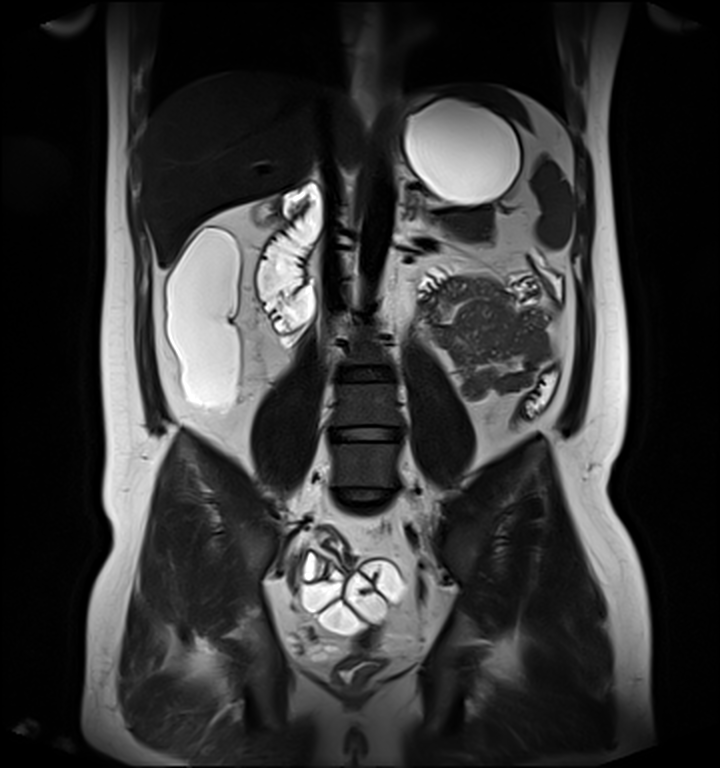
Magnetic resonance enterography at 3 T, coronal T2 HASTE.
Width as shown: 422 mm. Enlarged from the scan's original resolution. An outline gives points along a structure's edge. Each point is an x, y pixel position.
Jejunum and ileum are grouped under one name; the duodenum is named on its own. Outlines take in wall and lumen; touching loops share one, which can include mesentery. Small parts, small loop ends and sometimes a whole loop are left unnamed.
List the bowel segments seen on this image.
This slice shows the stomach on both sides of the midline, the duodenum to the right of the midline, the small intestine on both sides of the midline, the ascending colon to the right of the midline, the descending colon to the left of the midline, the sigmoid colon and the rectum.
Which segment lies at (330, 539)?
Sigmoid colon.
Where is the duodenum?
Outline 306,180 315,180 325,196 325,227 307,260 319,311 293,349 284,351 254,295 252,278 262,244 284,223 276,213 278,204 274,198.
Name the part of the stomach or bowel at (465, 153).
Stomach.
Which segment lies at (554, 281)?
Descending colon.
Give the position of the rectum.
Outline 374,624 381,629 371,657 385,658 387,665 361,689 344,689 332,681 332,668 354,653 354,636.
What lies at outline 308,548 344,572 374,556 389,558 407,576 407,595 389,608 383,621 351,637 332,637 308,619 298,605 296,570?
Small intestine.